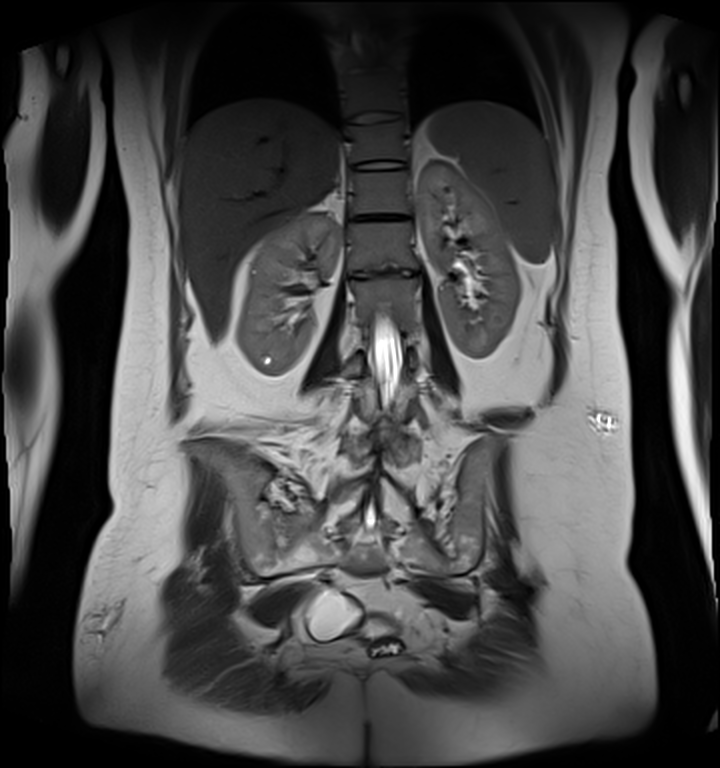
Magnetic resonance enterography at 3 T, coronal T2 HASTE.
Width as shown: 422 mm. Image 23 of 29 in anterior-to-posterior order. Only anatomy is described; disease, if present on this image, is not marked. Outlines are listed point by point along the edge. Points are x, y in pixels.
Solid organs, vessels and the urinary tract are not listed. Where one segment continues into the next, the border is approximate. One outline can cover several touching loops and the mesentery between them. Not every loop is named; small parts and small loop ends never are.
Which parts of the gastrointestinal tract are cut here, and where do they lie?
This slice shows the rectum.
Rectum: outline 324,588 343,588 368,612 393,616 401,624 399,637 405,649 393,657 372,659 366,653 366,646 355,637 342,637 329,643 316,643 310,639 304,629 304,612 314,596.